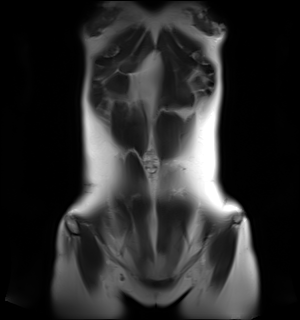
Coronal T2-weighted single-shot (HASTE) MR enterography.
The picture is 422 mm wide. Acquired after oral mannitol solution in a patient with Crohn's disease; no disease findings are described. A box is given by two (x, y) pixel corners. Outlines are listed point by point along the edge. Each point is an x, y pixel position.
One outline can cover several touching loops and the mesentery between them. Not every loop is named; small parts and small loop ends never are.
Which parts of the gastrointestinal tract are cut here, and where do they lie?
The slice passes through the stomach on the patient's right.
The stomach lies at box (105, 72)-(130, 94).